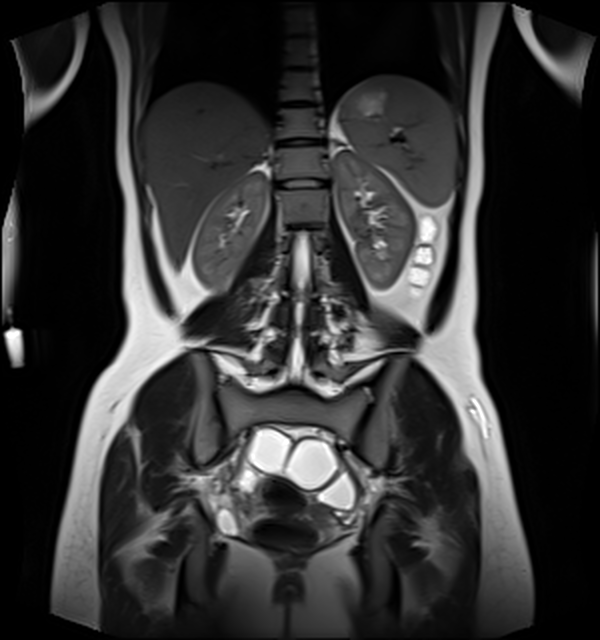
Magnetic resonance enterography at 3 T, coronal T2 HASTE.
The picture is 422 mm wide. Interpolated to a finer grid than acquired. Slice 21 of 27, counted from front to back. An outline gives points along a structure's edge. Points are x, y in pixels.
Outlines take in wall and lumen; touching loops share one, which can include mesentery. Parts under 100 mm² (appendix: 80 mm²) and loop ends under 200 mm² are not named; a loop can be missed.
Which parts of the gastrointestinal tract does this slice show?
The slice passes through the stomach on the patient's left, the descending colon on the patient's left, the sigmoid colon on both sides of the midline and the rectum.
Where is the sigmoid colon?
Outline 266,426 277,428 294,440 315,436 329,442 339,460 339,469 353,474 357,480 355,507 351,511 332,511 320,505 313,493 302,491 281,477 261,473 257,474 257,487 253,491 242,489 240,478 246,470 252,469 248,461 250,440 256,430.
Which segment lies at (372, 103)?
Stomach.
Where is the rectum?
Outline 270,480 281,482 305,496 305,505 293,519 317,532 319,539 313,547 299,553 276,551 262,545 252,535 252,526 256,522 272,517 264,499 264,488.
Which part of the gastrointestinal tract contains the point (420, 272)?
Descending colon.